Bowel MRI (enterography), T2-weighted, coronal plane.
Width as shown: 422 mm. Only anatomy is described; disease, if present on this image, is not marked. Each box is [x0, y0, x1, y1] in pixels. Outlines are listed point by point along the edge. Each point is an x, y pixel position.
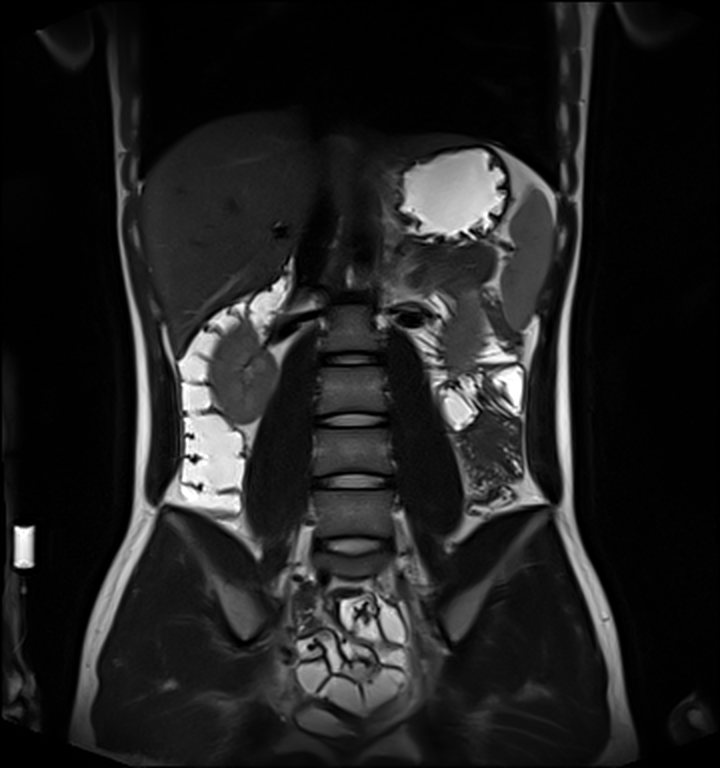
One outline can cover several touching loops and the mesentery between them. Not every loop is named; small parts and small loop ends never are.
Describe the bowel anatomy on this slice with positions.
The stomach lies at box [394, 144, 511, 245].
The duodenum lies at outline 290,256 295,258 293,293 287,309 267,328 265,339 260,341 246,319 246,302 282,271.
The jejunum/ileum appears in 2 parts: box [294, 582, 409, 715]; outline 432,292 439,292 451,306 451,317 443,324 439,337 445,365 452,374 472,369 474,356 488,334 509,344 525,368 521,412 523,475 513,489 504,485 487,499 472,499 468,493 466,464 442,417 414,343 416,332 434,317 426,303.
The ascending colon is seen at box [174, 306, 247, 525].
The descending colon lies in 2 separate regions: outline 484,286 493,288 495,299 505,308 511,329 521,336 517,347 500,341 494,333 490,316 482,305; outline 504,486 509,486 517,494 517,499 507,507 494,511 486,500.
The sigmoid colon appears in 2 parts: outline 338,588 365,588 365,589 362,589 361,591 356,591 355,593 346,593 345,595 336,595 333,598 335,600 335,613 337,614 337,623 336,623 332,619 332,616 324,609 324,606 322,605 322,600 324,599 324,596 326,594 329,594 332,590 337,590; box [466, 500, 493, 515].
The rectum is seen at box [292, 698, 363, 743].